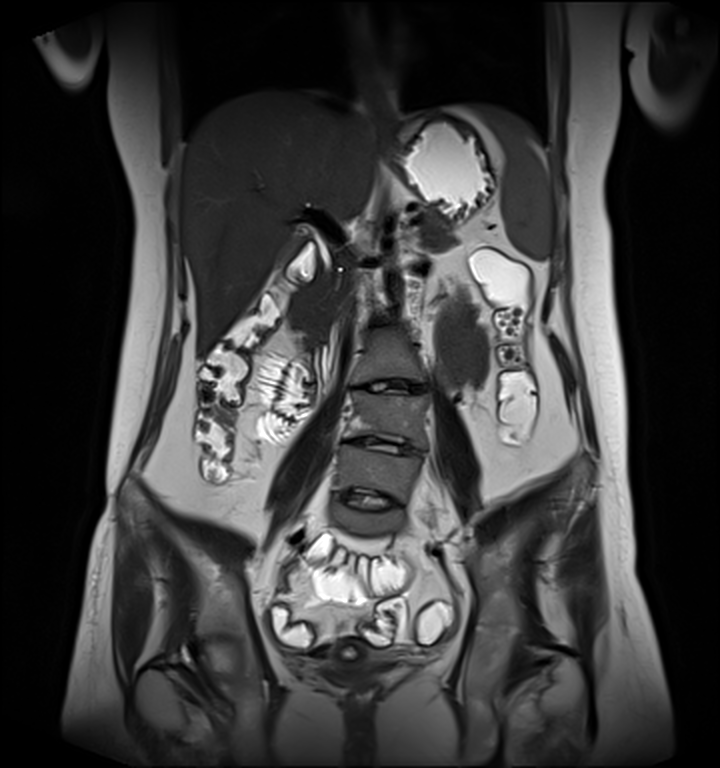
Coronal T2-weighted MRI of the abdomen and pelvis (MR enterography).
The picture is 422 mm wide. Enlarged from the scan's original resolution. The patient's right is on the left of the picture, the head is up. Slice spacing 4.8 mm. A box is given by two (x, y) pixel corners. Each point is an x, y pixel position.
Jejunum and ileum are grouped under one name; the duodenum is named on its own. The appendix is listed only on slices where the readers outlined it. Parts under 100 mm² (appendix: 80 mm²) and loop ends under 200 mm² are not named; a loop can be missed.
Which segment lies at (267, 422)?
Jejunum/ileum.
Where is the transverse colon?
Box (254, 294)-(279, 331).
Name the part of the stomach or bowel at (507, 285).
Descending colon.
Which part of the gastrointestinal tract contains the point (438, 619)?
Sigmoid colon.
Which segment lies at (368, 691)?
Rectum.
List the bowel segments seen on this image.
This slice shows the stomach, the duodenum, the jejunum/ileum, the ascending colon on the patient's right, the transverse colon on the patient's right, the descending colon on the patient's left, the sigmoid colon on the patient's left and the rectum.